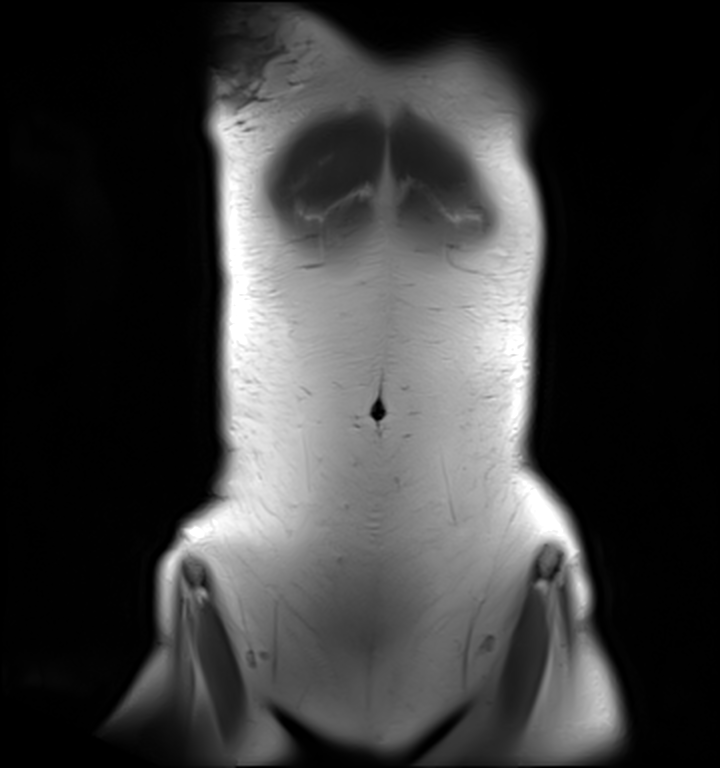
MR enterography, coronal T2-weighted HASTE.
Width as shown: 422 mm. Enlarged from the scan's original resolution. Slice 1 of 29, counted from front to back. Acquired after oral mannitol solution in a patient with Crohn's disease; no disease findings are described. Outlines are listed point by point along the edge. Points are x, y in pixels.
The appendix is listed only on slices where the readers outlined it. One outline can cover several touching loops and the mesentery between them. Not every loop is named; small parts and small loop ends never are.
None of the segments from stomach to rectum is seen here.